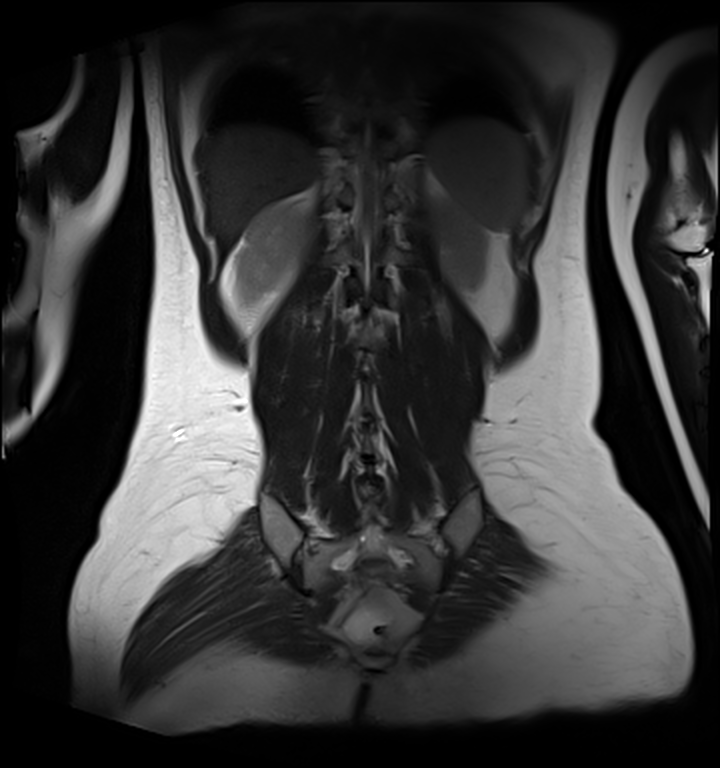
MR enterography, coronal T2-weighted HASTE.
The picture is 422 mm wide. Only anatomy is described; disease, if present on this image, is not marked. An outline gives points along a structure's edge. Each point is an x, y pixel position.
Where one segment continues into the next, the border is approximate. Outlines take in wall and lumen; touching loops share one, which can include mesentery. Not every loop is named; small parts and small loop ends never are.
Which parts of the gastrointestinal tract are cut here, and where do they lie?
This slice shows the rectum.
Rectum: outline 360,602 381,604 391,616 381,641 369,647 352,643 340,627 344,616.